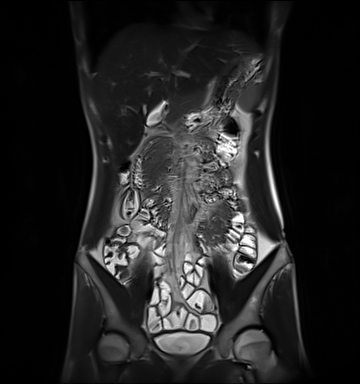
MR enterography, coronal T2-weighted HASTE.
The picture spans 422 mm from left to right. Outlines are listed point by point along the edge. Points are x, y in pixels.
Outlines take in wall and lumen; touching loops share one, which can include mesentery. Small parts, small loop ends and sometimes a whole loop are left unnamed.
This slice shows the stomach, the duodenum, the small intestine (jejunum and ileum) on both sides of the midline, the cecum to the right of the midline, the ascending colon to the right of the midline, the transverse colon on both sides of the midline, the descending colon to the left of the midline and the sigmoid colon.
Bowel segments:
- Stomach: outline (255, 52) (261, 52) (265, 56) (265, 66) (262, 74) (240, 92) (233, 108) (223, 120) (211, 126) (207, 130) (202, 127) (199, 130) (189, 132) (183, 124) (184, 114) (208, 106) (212, 102) (212, 93) (216, 83) (229, 73) (244, 54)
- Duodenum: outline (162, 99) (168, 101) (167, 114) (157, 125) (153, 127) (146, 126) (144, 123) (146, 109)
- Small intestine (jejunum and ileum): outline (128, 265) (127, 270) (129, 274) (129, 278) (126, 283) (123, 283) (118, 279) (121, 277) (118, 274) (123, 269) (125, 269); outline (160, 138) (170, 139) (173, 146) (171, 152) (165, 155) (156, 164) (156, 181) (163, 186) (162, 193) (168, 193) (172, 198) (168, 214) (169, 228) (166, 237) (167, 269) (163, 277) (171, 288) (174, 303) (184, 305) (190, 312) (198, 316) (213, 315) (217, 318) (217, 325) (212, 331) (178, 328) (164, 329) (155, 333) (150, 332) (146, 325) (146, 318) (147, 308) (154, 287) (154, 279) (148, 252) (143, 249) (138, 256) (129, 263) (128, 256) (121, 249) (126, 243) (135, 240) (130, 222) (139, 211) (141, 204) (139, 193) (131, 187) (131, 172) (134, 163) (148, 142); outline (201, 141) (212, 142) (214, 156) (218, 165) (222, 168) (228, 167) (232, 171) (233, 181) (238, 187) (238, 196) (244, 201) (246, 207) (246, 224) (249, 225) (244, 229) (235, 252) (228, 254) (215, 252) (209, 258) (200, 284) (184, 299) (178, 287) (178, 277) (183, 274) (182, 264) (185, 255) (189, 254) (193, 263) (197, 259) (200, 253) (194, 241) (194, 234) (200, 223) (203, 222) (208, 225) (210, 223) (211, 216) (218, 210) (221, 203) (220, 201) (206, 203) (200, 196) (200, 192) (208, 187) (212, 176) (211, 173) (205, 171) (197, 162) (194, 154) (195, 145)
- Cecum: outline (119, 247) (127, 256) (128, 264) (114, 276) (106, 269) (103, 262) (103, 256)
- Ascending colon: outline (123, 224) (130, 225) (132, 230) (131, 234) (120, 246) (115, 247) (111, 251) (108, 251) (102, 255) (105, 237) (109, 237) (115, 228)
- Transverse colon: outline (125, 160) (130, 161) (129, 186) (138, 193) (140, 199) (138, 211) (129, 221) (124, 220) (119, 213) (124, 189) (119, 188) (116, 179) (116, 172); outline (231, 116) (234, 118) (240, 130) (239, 147) (237, 156) (231, 164) (223, 166) (215, 153) (215, 142) (224, 129) (226, 121)
- Descending colon: outline (249, 226) (253, 228) (257, 240) (257, 260) (249, 271) (248, 266) (237, 261) (233, 262) (233, 255) (240, 247) (239, 242) (245, 229)
- Sigmoid colon: outline (198, 288) (203, 288) (212, 296) (215, 304) (213, 313) (200, 314) (186, 303) (186, 299); outline (235, 262) (248, 267) (248, 272) (242, 273) (238, 277) (233, 276) (232, 265)